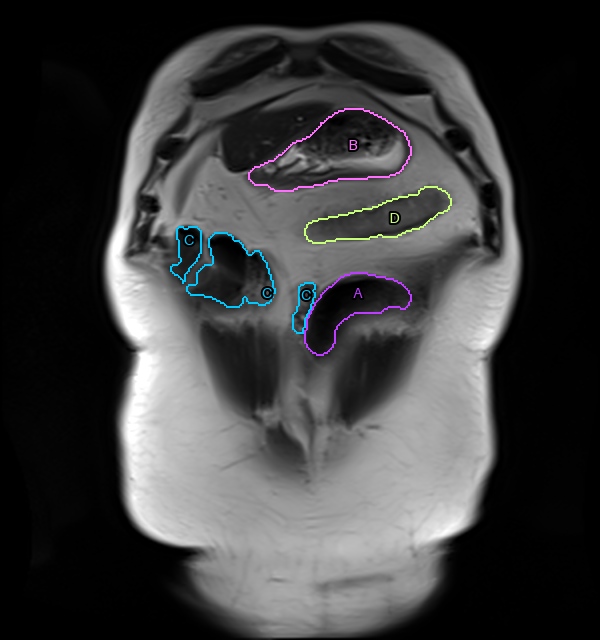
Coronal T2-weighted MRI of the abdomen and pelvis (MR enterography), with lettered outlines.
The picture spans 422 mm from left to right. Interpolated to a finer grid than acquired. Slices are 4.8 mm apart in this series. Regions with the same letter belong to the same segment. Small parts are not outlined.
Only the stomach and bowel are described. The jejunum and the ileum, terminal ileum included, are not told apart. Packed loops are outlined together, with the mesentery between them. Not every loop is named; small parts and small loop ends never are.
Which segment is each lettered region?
A: sigmoid colon
B: stomach
C: small intestine (jejunum and ileum)
D: transverse colon